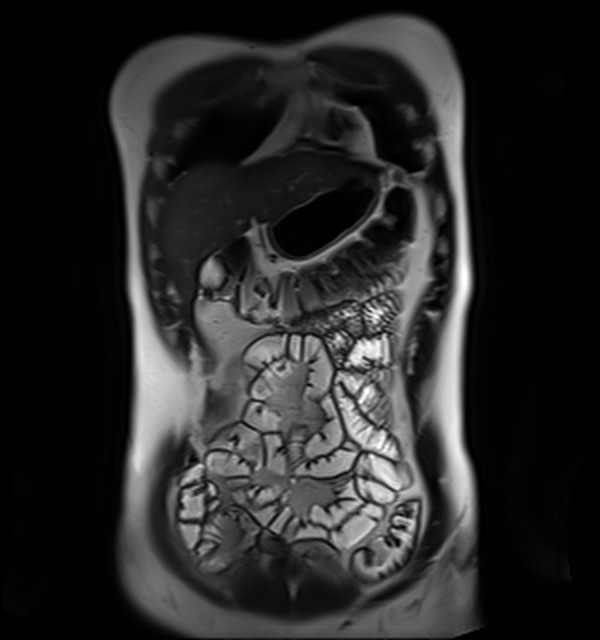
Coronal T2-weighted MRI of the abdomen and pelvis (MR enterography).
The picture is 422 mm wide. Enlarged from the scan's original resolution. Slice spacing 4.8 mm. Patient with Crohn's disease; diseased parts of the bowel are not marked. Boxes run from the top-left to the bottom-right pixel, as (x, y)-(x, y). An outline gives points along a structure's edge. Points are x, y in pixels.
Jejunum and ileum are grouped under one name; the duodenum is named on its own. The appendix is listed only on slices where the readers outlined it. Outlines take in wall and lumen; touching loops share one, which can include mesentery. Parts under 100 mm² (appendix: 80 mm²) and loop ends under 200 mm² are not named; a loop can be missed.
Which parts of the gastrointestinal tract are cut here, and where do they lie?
Seen on this image: the stomach, the small intestine on both sides of the midline, the transverse colon on both sides of the midline and the sigmoid colon to the left of the midline.
The stomach occupies outline (354, 172) (369, 172) (379, 180) (379, 201) (373, 213) (325, 251) (301, 261) (284, 259) (268, 241) (268, 226) (296, 204).
The small intestine is seen at outline (394, 268) (403, 272) (403, 279) (393, 286) (401, 296) (401, 311) (393, 322) (391, 381) (385, 388) (389, 402) (387, 427) (399, 440) (403, 461) (407, 462) (413, 476) (411, 485) (402, 489) (395, 501) (385, 508) (383, 519) (365, 539) (341, 552) (337, 563) (308, 565) (294, 557) (285, 545) (278, 545) (271, 563) (267, 567) (258, 567) (238, 549) (236, 532) (228, 531) (219, 549) (233, 558) (231, 567) (219, 575) (200, 573) (192, 556) (182, 547) (176, 531) (174, 512) (178, 478) (188, 464) (204, 457) (208, 449) (206, 440) (216, 430) (240, 417) (242, 406) (248, 399) (248, 382) (239, 373) (228, 373) (230, 362) (239, 362) (242, 350) (266, 332) (276, 328) (301, 332) (308, 320) (322, 310) (350, 298) (363, 300) (366, 286), minus the area inside outline (300, 364) (305, 366) (301, 397) (317, 404) (323, 414) (323, 421) (315, 431) (310, 431) (303, 423) (296, 423) (284, 433) (282, 416) (268, 405) (268, 400) (274, 393) (276, 382) (289, 378), outline (260, 470) (287, 478) (290, 486) (297, 484) (302, 478) (327, 482) (335, 497) (329, 503) (312, 503) (300, 515) (290, 505) (289, 487) (279, 483) (260, 485) (252, 481) (252, 476) and outline (210, 474) (221, 478) (225, 487) (229, 490) (229, 499) (231, 501) (227, 505) (224, 505) (224, 502) (220, 497) (220, 488) (218, 487) (218, 484) (208, 477).
The transverse colon occupies outline (394, 172) (403, 176) (403, 181) (415, 194) (415, 239) (403, 248) (401, 257) (385, 273) (372, 279) (361, 291) (348, 293) (341, 301) (312, 313) (297, 325) (252, 325) (234, 313) (229, 301) (210, 297) (224, 277) (220, 248) (230, 240) (245, 236) (251, 244) (257, 269) (275, 282) (278, 274) (323, 262) (340, 246) (355, 240) (364, 226) (380, 215) (384, 196) (394, 183).
The sigmoid colon occupies outline (408, 498) (421, 500) (421, 523) (413, 555) (397, 573) (383, 581) (371, 585) (360, 583) (348, 567) (350, 554) (374, 538) (385, 536) (392, 512).